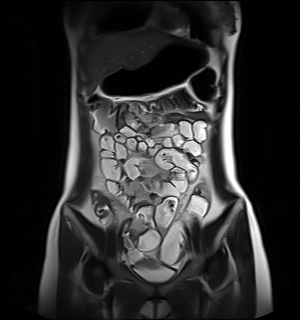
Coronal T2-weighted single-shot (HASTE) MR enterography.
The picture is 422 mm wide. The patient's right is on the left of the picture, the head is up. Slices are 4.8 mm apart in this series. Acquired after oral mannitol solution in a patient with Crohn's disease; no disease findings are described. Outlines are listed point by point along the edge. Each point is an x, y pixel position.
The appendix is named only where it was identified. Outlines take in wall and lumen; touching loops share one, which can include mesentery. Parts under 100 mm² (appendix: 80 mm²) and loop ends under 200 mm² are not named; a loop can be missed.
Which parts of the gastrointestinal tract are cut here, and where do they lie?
The stomach lies at outline (179, 40) (186, 40) (204, 47) (209, 56) (206, 64) (192, 73) (183, 83) (169, 87) (159, 92) (149, 93) (142, 96) (111, 96) (105, 94) (101, 90) (101, 83) (107, 75) (122, 68) (138, 68) (151, 60) (162, 48).
The small intestine (jejunum and ileum) lies in 2 separate regions: outline (91, 190) (100, 190) (104, 194) (105, 198) (109, 202) (113, 214) (117, 218) (117, 221) (114, 224) (105, 228) (102, 227) (100, 221) (94, 214) (94, 207) (91, 203); outline (130, 102) (139, 102) (153, 114) (161, 117) (166, 117) (168, 114) (172, 113) (184, 116) (190, 111) (194, 111) (196, 104) (199, 103) (206, 108) (204, 112) (211, 121) (211, 124) (206, 128) (207, 137) (201, 144) (203, 150) (201, 154) (202, 160) (198, 167) (198, 175) (195, 181) (188, 186) (187, 190) (178, 197) (179, 202) (173, 221) (167, 229) (159, 230) (161, 235) (159, 245) (147, 252) (142, 252) (136, 248) (130, 250) (124, 246) (122, 225) (126, 219) (132, 219) (129, 229) (132, 231) (135, 236) (139, 232) (145, 230) (146, 227) (115, 196) (108, 191) (105, 185) (106, 178) (103, 175) (99, 164) (99, 138) (104, 134) (114, 134) (125, 124) (122, 113) (128, 111) (128, 105), minus the area inside outline (135, 131) (138, 131) (141, 133) (145, 134) (145, 137) (141, 137) (140, 136) (139, 136) (137, 132), outline (155, 137) (157, 139) (161, 139) (161, 140) (159, 142) (157, 142) (153, 138), outline (133, 152) (141, 152) (145, 157) (153, 158) (154, 163) (160, 169) (168, 171) (167, 179) (163, 179) (159, 173) (156, 173) (149, 180) (146, 180) (142, 175) (143, 173) (139, 167) (141, 162) (140, 160) (137, 157) (131, 155) and outline (135, 180) (139, 181) (142, 188) (149, 193) (148, 195) (151, 200) (160, 198) (160, 201) (156, 204) (146, 201) (134, 202) (135, 196) (124, 192) (124, 187) (122, 185) (122, 183) (129, 183).
Transverse colon, 2 separate parts: outline (181, 87) (187, 88) (195, 99) (196, 103) (189, 108) (164, 110) (159, 115) (153, 113) (139, 101) (130, 101) (127, 105) (127, 111) (121, 113) (124, 124) (117, 131) (101, 135) (92, 129) (92, 119) (89, 113) (91, 103) (86, 103) (90, 95) (98, 94) (109, 98) (114, 103) (128, 100) (148, 102); outline (205, 67) (212, 68) (216, 75) (214, 82) (216, 92) (211, 101) (201, 100) (196, 95) (189, 82) (192, 76).
The descending colon is seen at outline (202, 179) (205, 181) (211, 193) (211, 207) (204, 218) (198, 219) (192, 213) (184, 209) (194, 187).
The sigmoid colon is seen at outline (184, 210) (192, 214) (197, 219) (191, 223) (191, 226) (185, 236) (179, 260) (172, 265) (169, 265) (158, 258) (159, 246) (168, 228).